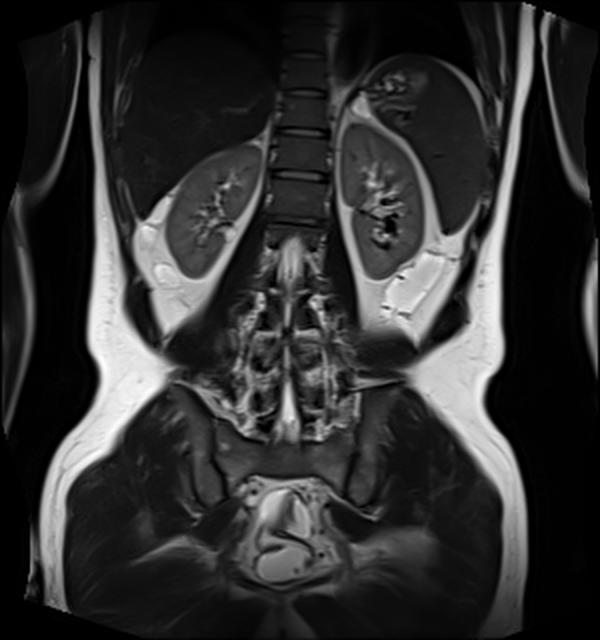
Coronal T2-weighted MRI of the abdomen and pelvis (MR enterography).
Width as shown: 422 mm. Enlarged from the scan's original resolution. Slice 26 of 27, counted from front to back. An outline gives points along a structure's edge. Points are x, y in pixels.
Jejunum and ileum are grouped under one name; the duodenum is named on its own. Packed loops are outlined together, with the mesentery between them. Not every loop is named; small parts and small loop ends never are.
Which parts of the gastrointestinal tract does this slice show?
Seen on this image: the stomach on the patient's left, the ascending colon on the patient's right, the descending colon on the patient's left, the sigmoid colon and the rectum.
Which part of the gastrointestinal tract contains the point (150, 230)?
Ascending colon.
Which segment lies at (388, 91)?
Stomach.
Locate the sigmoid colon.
Outline 282,486 297,491 287,494 289,503 287,509 283,510 283,523 270,529 258,519 258,504 266,492.
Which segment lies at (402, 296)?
Descending colon.
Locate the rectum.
Outline 290,492 299,492 309,504 313,535 307,541 313,546 315,561 305,577 287,585 270,585 258,579 252,571 252,560 258,553 254,538 260,524 275,530 284,523.